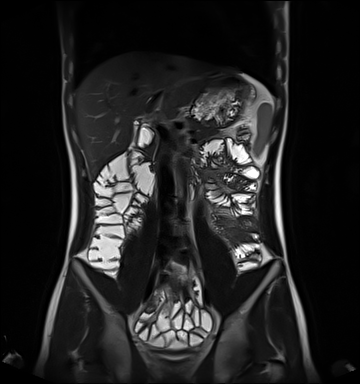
Bowel MRI (enterography), T2-weighted, coronal plane.
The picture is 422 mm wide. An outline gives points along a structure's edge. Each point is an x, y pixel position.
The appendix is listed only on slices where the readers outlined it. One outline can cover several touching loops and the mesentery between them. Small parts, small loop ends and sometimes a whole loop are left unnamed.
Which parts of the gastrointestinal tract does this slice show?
This slice shows the stomach, the duodenum on both sides, the jejunum/ileum on both sides, the cecum on the right side, the ascending colon on the right side, the transverse colon on both sides, the descending colon on the left side and the sigmoid colon on the left side.
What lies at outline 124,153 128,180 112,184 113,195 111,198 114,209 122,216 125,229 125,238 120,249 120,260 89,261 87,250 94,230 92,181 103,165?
Ascending colon.
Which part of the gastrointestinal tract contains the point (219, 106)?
Stomach.
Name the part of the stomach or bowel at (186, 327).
Jejunum/ileum.
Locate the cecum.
Outline 90,261 118,261 118,269 116,274 112,277 102,272 100,269 92,266 89,262.
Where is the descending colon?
Outline 243,125 248,126 251,132 248,149 244,142 239,142 236,139 237,129.